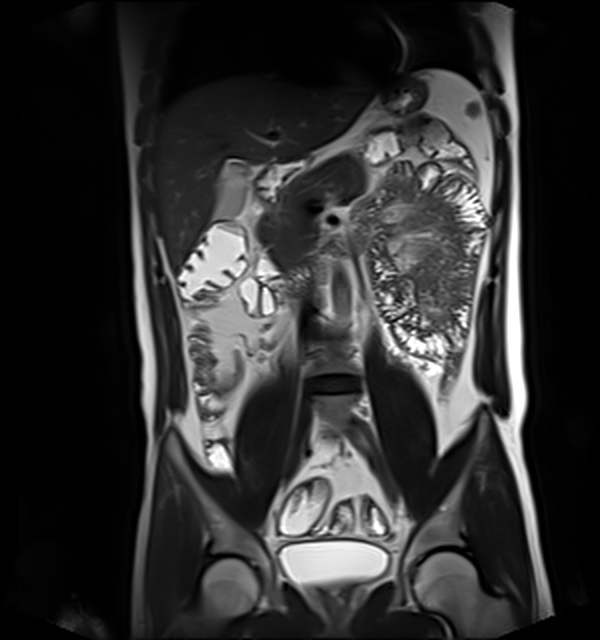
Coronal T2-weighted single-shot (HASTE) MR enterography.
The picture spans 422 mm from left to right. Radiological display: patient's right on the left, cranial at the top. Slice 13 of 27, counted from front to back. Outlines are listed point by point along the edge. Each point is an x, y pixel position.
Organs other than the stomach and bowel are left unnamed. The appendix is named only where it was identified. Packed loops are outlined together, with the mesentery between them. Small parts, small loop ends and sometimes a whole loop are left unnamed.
Seen on this image: the stomach to the left of the midline, the duodenum on both sides of the midline, the small intestine on both sides of the midline, the cecum to the right of the midline, the ascending colon to the right of the midline, the transverse colon to the left of the midline, the descending colon to the left of the midline and the sigmoid colon on both sides of the midline.
The stomach is seen at outline 402,76 413,76 427,82 429,97 417,113 407,117 394,117 382,105 380,92 384,86.
The duodenum lies in 3 separate regions: outline 298,154 313,154 315,161 294,171 283,183 277,184 281,192 277,205 270,207 256,199 252,193 252,182 258,172 270,162; outline 312,254 319,256 325,268 323,285 316,287 308,281 303,289 290,295 284,287 284,278 301,268 306,258; outline 378,188 387,194 387,205 367,222 371,230 367,247 355,257 336,257 326,253 324,244 328,238 336,234 347,236 358,229 360,224 352,221 350,210 358,200 369,196.
The small intestine lies in 4 separate regions: outline 192,326 209,326 213,330 207,337 213,340 209,347 219,360 215,366 215,383 220,390 234,379 232,350 239,350 245,362 245,377 231,395 222,397 219,389 202,389 195,393 192,391 192,370 196,366 188,357 190,344 186,339 192,333; outline 222,436 229,442 227,449 231,454 231,469 212,467 206,457 206,450 212,445 212,440; outline 262,252 269,254 271,263 279,270 287,297 273,313 254,317 244,309 238,295 238,284 242,278 256,275 256,258; outline 398,160 411,160 412,164 435,160 444,174 465,174 479,186 479,197 487,214 487,225 483,230 485,247 479,256 467,349 448,351 443,369 437,375 428,375 421,367 390,353 388,344 382,339 382,316 374,297 376,290 370,285 370,276 364,265 364,252 372,239 368,222 388,205 388,194 382,191 380,184 388,166 393,166.
Cecum: outline 202,390 219,392 225,400 225,413 219,419 198,419 194,396.
The ascending colon lies at outline 214,220 233,220 243,226 249,238 249,251 245,254 249,267 223,291 207,294 219,298 217,307 184,309 176,293 176,280 204,230.
The transverse colon lies at outline 416,114 429,114 439,118 451,130 449,141 433,155 426,155 417,147 410,147 381,167 370,167 362,153 368,134 378,126 403,124.
The descending colon lies in 2 separate regions: outline 454,136 467,146 469,155 475,160 473,173 466,171 459,163 445,159 436,161 432,157; outline 450,352 463,352 463,363 459,371 450,371 444,365.
The sigmoid colon appears in 2 parts: outline 312,476 327,478 333,490 333,497 315,527 321,528 326,523 336,502 353,496 353,531 317,537 276,537 272,512 280,507 284,496 296,484; outline 362,494 367,494 387,516 389,531 395,532 393,541 386,543 383,539 368,537 360,529.